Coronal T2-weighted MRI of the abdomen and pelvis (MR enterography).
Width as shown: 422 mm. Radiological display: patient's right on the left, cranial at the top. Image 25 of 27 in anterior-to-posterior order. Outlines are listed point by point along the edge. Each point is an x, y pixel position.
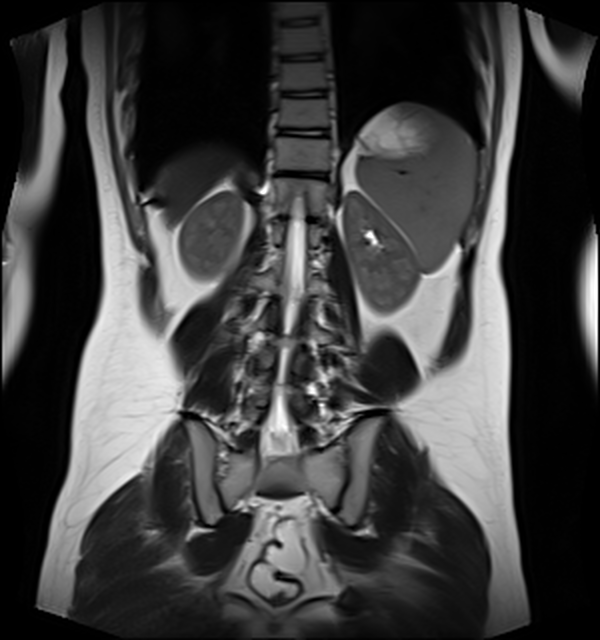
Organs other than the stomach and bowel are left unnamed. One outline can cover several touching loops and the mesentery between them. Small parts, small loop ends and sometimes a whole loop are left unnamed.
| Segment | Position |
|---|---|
| stomach | outline (386, 106) (399, 106) (404, 112) (427, 120) (429, 125) (419, 149) (403, 157) (380, 157) (362, 147) (358, 130) (370, 116) |
| sigmoid colon | outline (282, 516) (293, 516) (299, 522) (303, 541) (284, 541) (274, 537) (274, 524) |
| rectum | outline (272, 538) (303, 542) (309, 554) (307, 567) (299, 576) (305, 591) (283, 607) (268, 605) (246, 585) (250, 564) |